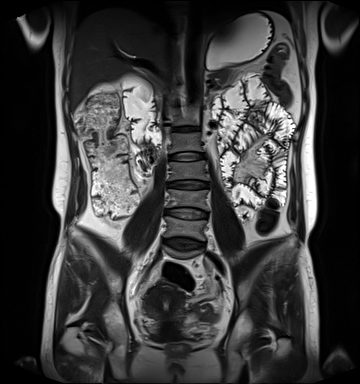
Bowel MRI (enterography), T2-weighted, coronal plane.
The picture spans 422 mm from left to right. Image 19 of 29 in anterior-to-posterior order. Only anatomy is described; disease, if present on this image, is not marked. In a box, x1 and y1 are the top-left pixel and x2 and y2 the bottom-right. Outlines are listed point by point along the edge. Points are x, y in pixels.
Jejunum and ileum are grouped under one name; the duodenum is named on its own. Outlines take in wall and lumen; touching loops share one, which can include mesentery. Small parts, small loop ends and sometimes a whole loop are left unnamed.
This slice shows the stomach on the left side, the duodenum on both sides, the small intestine (jejunum and ileum) on both sides, the ascending colon on the right side, the descending colon on the left side, the sigmoid colon and the rectum.
{"stomach": "box x1=204 y1=11 x2=274 y2=71", "duodenum": "box x1=120 y1=75 x2=163 y2=148; box x1=210 y1=92 x2=221 y2=125", "small intestine (jejunum and ileum)": "box x1=130 y1=144 x2=156 y2=181; outline 247,72 254,72 260,76 272,98 291,114 295,123 295,130 288,149 287,197 285,203 280,205 274,197 269,196 251,219 243,221 235,212 223,184 215,139 222,110 219,92 228,86 240,74, excluding the area inside outline 264,136 267,136 267,137 255,150 257,159 264,164 261,176 257,177 250,175 244,181 236,181 234,179 236,166 241,161 245,153", "ascending colon": "box x1=74 y1=81 x2=138 y2=222", "descending colon": "box x1=255 y1=198 x2=279 y2=236; outline 279,42 284,42 289,48 289,57 280,71 281,78 289,85 293,94 293,100 286,107 280,104 278,98 262,80 262,76 265,72 264,67 268,63 267,57 273,47", "sigmoid colon": "box x1=161 y1=261 x2=195 y2=288; box x1=190 y1=303 x2=217 y2=323", "rectum": "box x1=163 y1=343 x2=192 y2=350"}